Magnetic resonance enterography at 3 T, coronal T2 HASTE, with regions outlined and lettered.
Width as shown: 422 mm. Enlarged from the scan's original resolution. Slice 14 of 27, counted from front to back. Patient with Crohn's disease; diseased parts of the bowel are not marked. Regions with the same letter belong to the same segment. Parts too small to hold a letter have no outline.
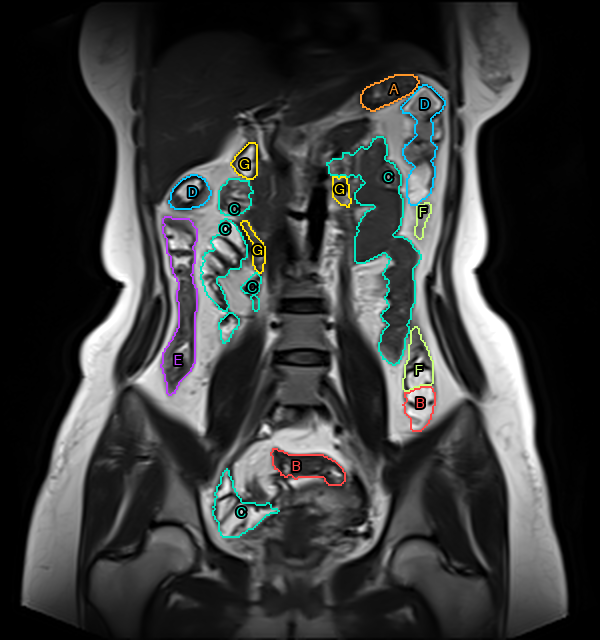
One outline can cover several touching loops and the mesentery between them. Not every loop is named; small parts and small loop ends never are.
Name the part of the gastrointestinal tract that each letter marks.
A: stomach
B: sigmoid colon
C: jejunum/ileum
D: transverse colon
E: ascending colon
F: descending colon
G: duodenum